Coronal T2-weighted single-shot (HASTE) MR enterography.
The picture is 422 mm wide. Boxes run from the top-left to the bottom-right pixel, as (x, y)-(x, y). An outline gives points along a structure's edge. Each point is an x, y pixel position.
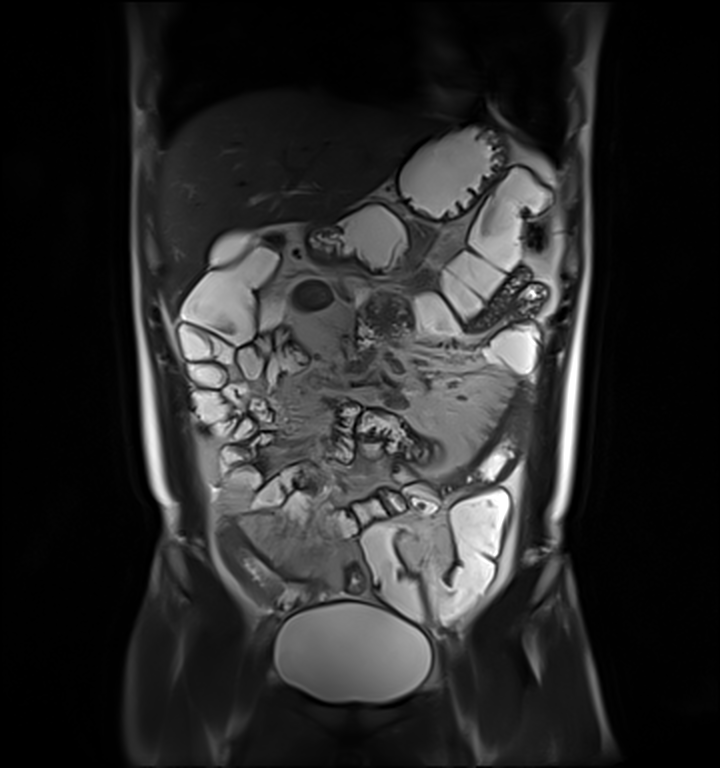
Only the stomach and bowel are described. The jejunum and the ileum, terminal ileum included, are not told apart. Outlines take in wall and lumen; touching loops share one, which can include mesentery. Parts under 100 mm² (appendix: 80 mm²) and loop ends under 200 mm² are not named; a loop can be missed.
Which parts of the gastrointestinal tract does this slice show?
This slice shows the stomach on both sides, the jejunum/ileum on both sides, the transverse colon on both sides, the descending colon on the left side and the sigmoid colon.
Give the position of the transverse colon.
Outline (268, 230) (279, 230) (287, 236) (278, 276) (297, 274) (304, 268) (319, 274) (287, 288) (281, 321) (269, 331) (258, 331) (243, 345) (228, 343) (205, 329) (182, 323) (178, 319) (178, 304) (198, 278) (212, 268) (235, 264); outline (512, 164) (531, 166) (551, 186) (551, 199) (535, 210) (525, 228) (525, 259) (467, 331) (445, 341) (420, 339) (412, 329) (407, 297) (383, 289) (370, 291) (354, 309) (336, 293) (342, 272) (355, 272) (368, 280) (407, 282) (416, 294) (435, 288) (444, 262) (464, 245) (468, 224) (478, 206).
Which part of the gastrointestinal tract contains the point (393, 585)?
Sigmoid colon.
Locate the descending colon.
Box (440, 486)-(511, 629); outline (552, 188) (555, 199) (547, 212) (551, 239) (545, 251) (532, 253) (526, 243) (526, 228) (536, 210) (552, 199).
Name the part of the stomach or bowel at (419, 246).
Jejunum/ileum.
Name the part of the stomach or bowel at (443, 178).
Stomach.